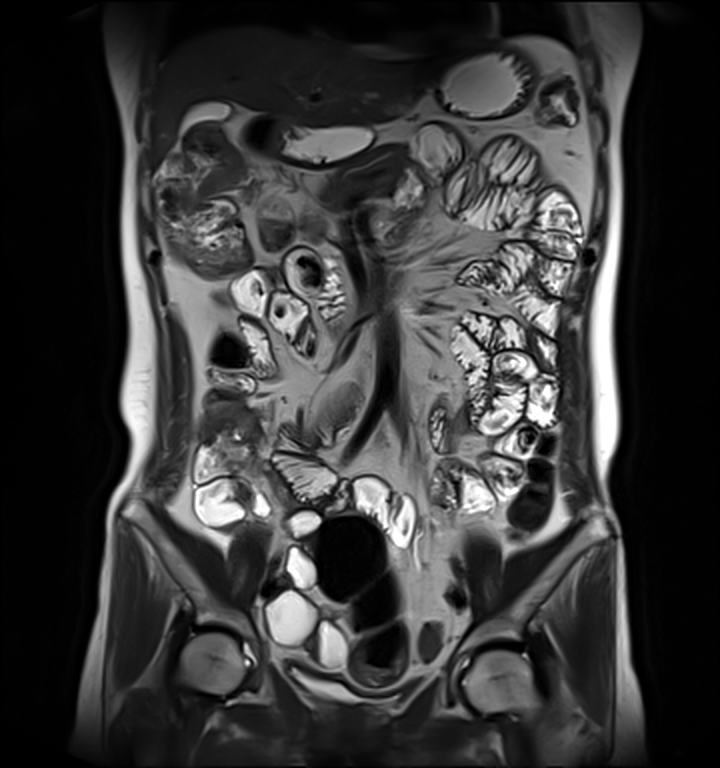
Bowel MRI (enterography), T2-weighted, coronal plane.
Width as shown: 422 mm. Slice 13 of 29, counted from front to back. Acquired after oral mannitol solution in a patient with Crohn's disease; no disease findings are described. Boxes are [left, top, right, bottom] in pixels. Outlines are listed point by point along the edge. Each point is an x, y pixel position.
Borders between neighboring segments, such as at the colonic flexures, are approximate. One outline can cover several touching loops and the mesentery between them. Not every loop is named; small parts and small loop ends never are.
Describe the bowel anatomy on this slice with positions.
Stomach, 2 separate parts: box [240, 114, 377, 169]; box [434, 42, 539, 121].
The small intestine appears in 4 parts: outline 348,384 359,388 359,405 337,432 335,443 320,449 317,455 344,480 377,476 391,482 398,492 411,496 421,518 421,535 413,547 396,547 381,525 351,507 326,515 305,539 292,539 282,525 288,513 284,494 272,487 255,465 240,461 241,447 224,447 214,441 222,434 231,434 245,442 263,428 265,445 261,455 267,456 284,422 299,420 311,428 316,408; outline 296,244 313,248 339,274 345,309 333,323 328,323 320,317 316,302 309,300 317,332 317,351 311,359 300,357 279,333 270,331 279,375 273,381 254,383 246,373 250,367 248,348 234,333 238,312 222,290 252,266 275,266 284,252; outline 292,544 299,544 309,554 317,570 315,575 321,580 319,589 314,585 303,593 317,606 320,616 339,618 349,636 351,661 341,669 326,669 301,645 284,647 266,633 262,610 276,594 290,587 282,564; outline 426,122 445,122 455,128 467,144 468,158 477,156 496,136 527,138 541,154 543,181 559,184 573,196 583,224 583,243 565,290 557,334 561,370 559,417 551,429 541,434 535,457 527,462 519,493 487,515 444,513 430,505 426,488 440,456 430,445 428,414 440,398 445,400 449,413 455,414 468,395 464,370 450,351 450,336 458,318 464,312 518,317 509,297 458,283 458,274 466,264 489,258 512,234 476,229 446,215 442,188 427,179 427,197 417,213 406,213 390,205 396,180 408,170 418,169 408,155 408,144, minus the area inside outline 470,432 489,440 489,449 475,458 475,465 454,455 458,436.
The cecum is seen at box [192, 442, 255, 545].
The ascending colon lies in 2 separate regions: box [152, 178, 253, 277]; box [196, 330, 257, 445].
The transverse colon lies in 3 separate regions: box [156, 120, 245, 191]; box [256, 208, 295, 251]; box [534, 70, 579, 127].
Descending colon: outline 544,434 555,436 555,449 549,457 541,458 545,464 543,475 532,477 528,473 528,462 538,457 536,446.
The sigmoid colon lies in 3 separate regions: outline 336,516 367,520 383,534 387,544 385,571 399,586 397,619 405,622 409,630 407,669 397,681 387,685 368,687 350,675 352,646 368,632 354,629 348,615 350,608 345,603 336,603 320,591 322,580 316,575 316,554 310,544 320,526; box [418, 620, 441, 663]; outline 548,462 551,462 555,481 551,486 553,499 547,506 545,523 539,531 526,533 523,541 514,543 508,537 512,527 508,523 508,508 520,497 522,490 544,475.